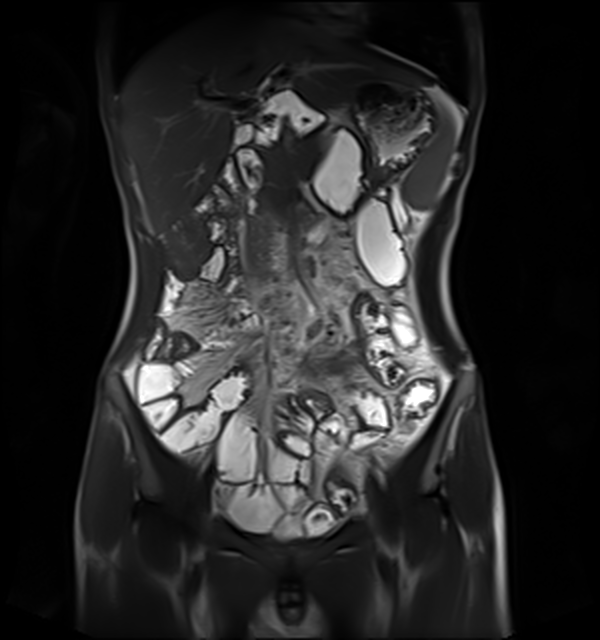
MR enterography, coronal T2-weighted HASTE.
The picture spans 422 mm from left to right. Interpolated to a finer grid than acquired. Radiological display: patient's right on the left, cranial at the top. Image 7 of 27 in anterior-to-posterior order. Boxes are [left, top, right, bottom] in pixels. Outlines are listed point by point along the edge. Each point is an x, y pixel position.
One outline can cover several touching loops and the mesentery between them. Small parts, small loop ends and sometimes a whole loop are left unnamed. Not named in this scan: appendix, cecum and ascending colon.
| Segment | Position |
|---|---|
| stomach | outline 364,82 385,82 423,90 435,106 437,127 409,167 382,181 355,215 338,219 314,199 308,185 310,172 322,151 320,138 312,135 300,139 286,131 275,147 260,149 252,143 254,124 260,117 260,104 266,94 278,88 293,88 327,114 330,128 347,126 355,130 350,119 350,106 356,88 |
| small intestine (jejunum and ileum) | outline 242,144 257,148 263,158 263,195 271,194 291,212 289,219 282,221 273,213 258,209 239,226 237,232 241,279 253,311 261,318 261,329 255,335 236,331 227,349 212,349 196,355 193,358 195,373 177,391 183,396 186,406 199,404 216,380 232,366 243,362 253,378 253,389 243,409 257,418 262,440 274,433 274,404 290,392 317,388 329,394 335,409 342,414 350,413 348,398 354,386 365,386 387,400 393,427 385,437 369,445 362,445 361,439 354,439 351,442 353,447 342,447 331,465 315,468 313,497 323,500 325,496 327,503 341,517 329,533 311,539 290,539 275,531 256,533 238,525 218,503 214,489 214,450 210,447 205,453 192,453 187,457 178,457 168,451 146,427 132,391 134,372 144,342 156,325 154,310 162,295 164,266 158,255 160,232 172,220 186,213 190,190 200,182 211,180 224,158, not counting the area inside outline 190,282 203,282 229,302 223,323 206,327 207,335 201,341 192,339 187,331 170,329 166,321 178,309 and outline 362,426 373,426 374,428 381,428 381,429 370,429 369,431 360,431 360,428 |
| transverse colon | box [242, 210, 273, 283]; outline 376,192 385,192 389,196 391,219 409,256 407,277 411,282 411,299 407,305 419,322 419,347 415,351 402,351 397,343 391,344 392,350 397,348 397,359 409,372 395,389 380,385 368,373 367,361 365,365 354,363 341,375 310,379 304,371 306,364 335,356 354,339 348,310 358,292 365,290 382,304 392,301 392,290 376,285 364,271 356,247 358,220 354,221 354,218 364,202 |
| descending colon | outline 394,180 411,214 411,227 405,232 407,249 398,237 392,219 392,200 386,193 386,184; outline 430,376 437,376 443,390 443,399 423,421 406,423 423,416 422,408 405,397 394,399 396,394 408,382 |
| sigmoid colon | outline 330,466 337,466 339,477 349,480 359,496 357,503 343,517 328,503 322,491 322,484; outline 396,398 405,398 408,402 419,406 423,415 405,423 396,421 394,417 394,400 |